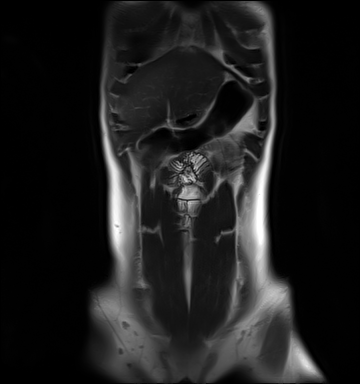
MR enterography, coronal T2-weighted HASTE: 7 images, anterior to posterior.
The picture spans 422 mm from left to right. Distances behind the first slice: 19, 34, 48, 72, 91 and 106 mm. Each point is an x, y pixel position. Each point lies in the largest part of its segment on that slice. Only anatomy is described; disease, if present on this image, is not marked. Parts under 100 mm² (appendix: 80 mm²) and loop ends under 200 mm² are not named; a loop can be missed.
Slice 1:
Stomach (192, 117), small intestine (jejunum and ileum) (191, 195), transverse colon (233, 102).
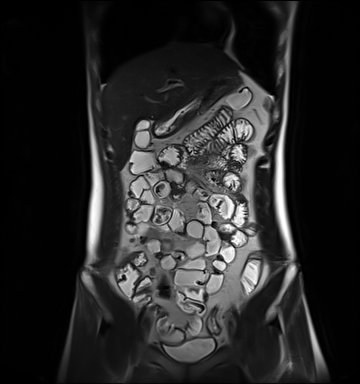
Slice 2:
Stomach (218, 88), small intestine (jejunum and ileum) (240, 214), cecum (126, 275), transverse colon (140, 161), sigmoid colon (251, 274).
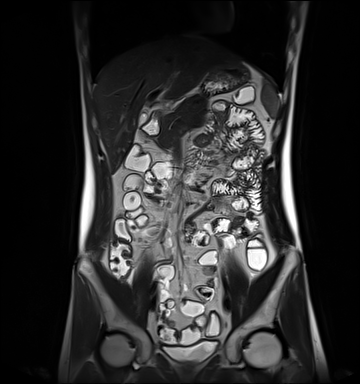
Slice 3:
Stomach (226, 80), duodenum (151, 128), small intestine (jejunum and ileum) (224, 222), cecum (119, 263), ascending colon (137, 159), transverse colon (246, 95), descending colon (257, 240), sigmoid colon (257, 258).
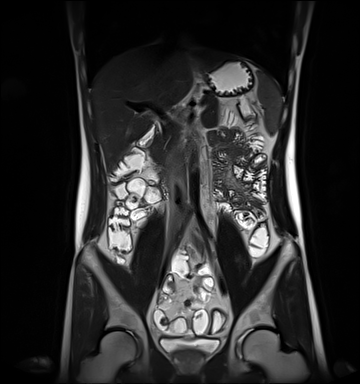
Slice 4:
Stomach (232, 78), duodenum (144, 141), small intestine (jejunum and ileum) (244, 224), ascending colon (119, 238), descending colon (260, 237), sigmoid colon (218, 317).
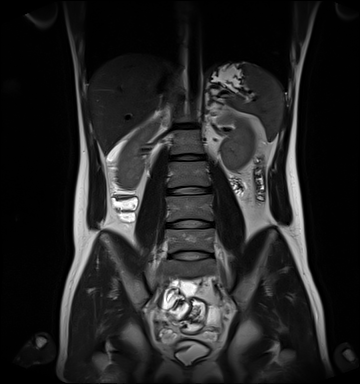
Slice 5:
Stomach (230, 75), small intestine (jejunum and ileum) (192, 290), ascending colon (124, 202), descending colon (259, 171), sigmoid colon (199, 308), rectum (187, 351).
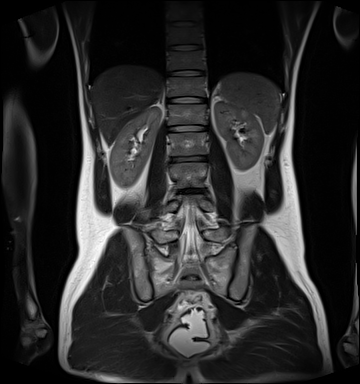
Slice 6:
Small intestine (jejunum and ileum) (184, 305), rectum (190, 338).
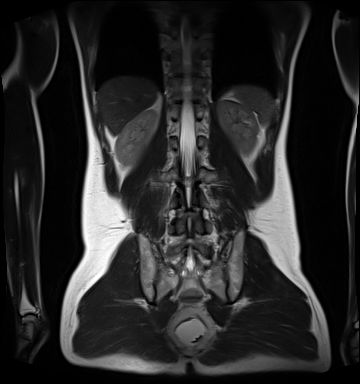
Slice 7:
Rectum (189, 332).
In order along the tract: stomach on slices 1, 2, 3, 4 and 5; duodenum on slices 3 and 4; small intestine (jejunum and ileum) on slices 1, 2, 3, 4, 5 and 6; cecum on slices 2 and 3; ascending colon on slices 3, 4 and 5; transverse colon on slices 1, 2 and 3; descending colon on slices 3, 4 and 5; sigmoid colon on slices 2, 3, 4 and 5; rectum on slices 5, 6 and 7.